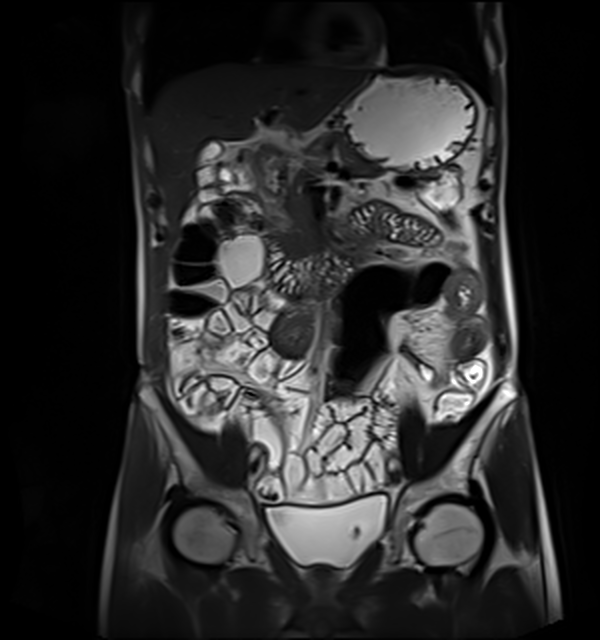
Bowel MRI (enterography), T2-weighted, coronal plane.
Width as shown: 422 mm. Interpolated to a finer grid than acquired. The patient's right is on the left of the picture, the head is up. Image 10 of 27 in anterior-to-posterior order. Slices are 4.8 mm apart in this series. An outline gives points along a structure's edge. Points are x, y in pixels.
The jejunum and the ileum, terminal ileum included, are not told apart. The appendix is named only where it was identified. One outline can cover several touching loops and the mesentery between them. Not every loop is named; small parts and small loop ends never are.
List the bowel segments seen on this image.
This slice shows the stomach, the duodenum on both sides of the midline, the small bowel on both sides of the midline, the ascending colon to the right of the midline, the transverse colon to the right of the midline, the descending colon to the left of the midline and the sigmoid colon.
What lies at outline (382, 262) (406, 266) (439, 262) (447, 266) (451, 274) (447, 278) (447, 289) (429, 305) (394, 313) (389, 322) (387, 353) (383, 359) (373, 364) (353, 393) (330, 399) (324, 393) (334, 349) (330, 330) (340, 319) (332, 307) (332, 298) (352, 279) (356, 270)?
Sigmoid colon.
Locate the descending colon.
Outline (444, 164) (459, 164) (463, 168) (463, 197) (451, 210) (457, 220) (455, 229) (448, 229) (442, 223) (441, 215) (424, 207) (416, 199) (415, 191) (400, 189) (392, 181) (394, 174) (429, 170).
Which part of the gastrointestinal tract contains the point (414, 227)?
Small bowel.